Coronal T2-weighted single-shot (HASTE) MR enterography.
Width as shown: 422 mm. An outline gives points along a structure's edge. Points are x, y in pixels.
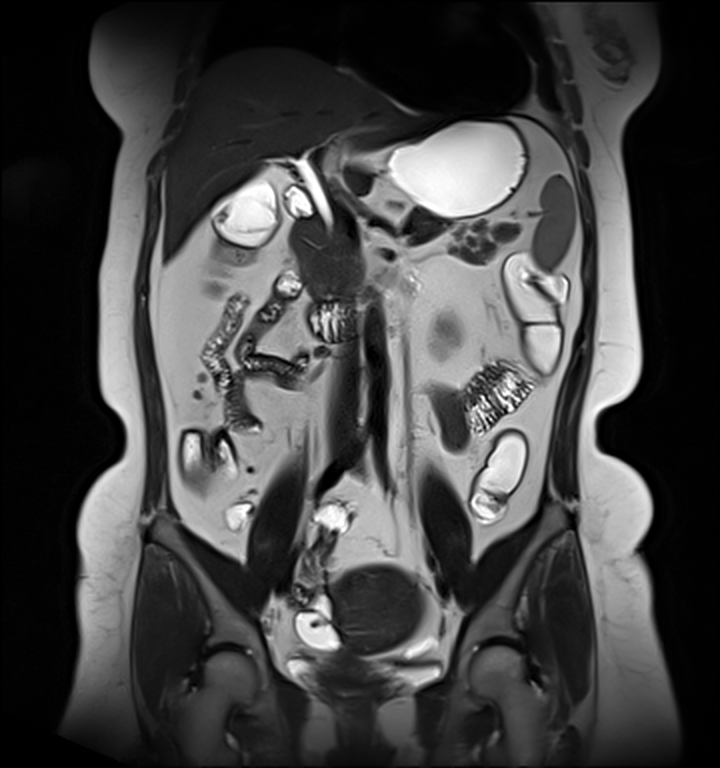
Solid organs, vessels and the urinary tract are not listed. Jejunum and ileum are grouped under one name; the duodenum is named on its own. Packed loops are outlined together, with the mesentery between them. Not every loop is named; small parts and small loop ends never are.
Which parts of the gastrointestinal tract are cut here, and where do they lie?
Seen on this image: the stomach, the duodenum, the small bowel on both sides, the cecum on the right side, the ascending colon on the right side, the descending colon on the left side and the sigmoid colon on both sides.
The stomach lies at outline (450, 118) (515, 122) (529, 146) (531, 159) (521, 187) (503, 207) (471, 221) (428, 211) (400, 193) (386, 177) (386, 158) (392, 148) (429, 136).
Duodenum, 2 separate parts: outline (290, 184) (305, 186) (311, 194) (315, 213) (305, 221) (296, 221) (282, 207) (282, 194); outline (312, 302) (337, 302) (347, 308) (353, 316) (353, 335) (341, 343) (312, 337) (304, 325) (304, 310).
Small bowel, 4 separate parts: outline (286, 266) (303, 280) (303, 293) (289, 302) (287, 313) (255, 351) (289, 360) (298, 350) (325, 346) (331, 355) (325, 360) (323, 371) (299, 391) (280, 389) (263, 377) (245, 382) (245, 399) (265, 427) (257, 433) (227, 434) (239, 454) (239, 473) (228, 477) (214, 467) (206, 439) (206, 434) (224, 421) (222, 398) (198, 358) (204, 340) (218, 323) (224, 300) (236, 292) (251, 294) (253, 303) (245, 310) (243, 328) (248, 316) (272, 291) (274, 276), excluding the area inside outline (236, 336) (237, 336) (237, 339) (235, 340) (235, 345) (231, 348) (231, 355) (235, 358) (235, 361) (237, 362) (237, 365) (239, 366) (239, 369) (237, 371) (234, 371) (232, 369) (232, 366) (230, 365) (230, 362) (228, 361) (228, 358) (226, 357) (226, 354) (224, 352) (230, 347) (230, 344) (232, 343) (232, 340); outline (252, 488) (257, 490) (257, 497) (253, 500) (255, 515) (241, 531) (232, 533) (222, 523) (222, 508); outline (302, 548) (309, 548) (327, 570) (327, 593) (333, 600) (333, 625) (341, 636) (341, 649) (337, 653) (320, 653) (292, 631) (292, 616) (300, 606) (292, 595) (288, 574); outline (498, 358) (527, 364) (541, 378) (541, 385) (534, 387) (513, 413) (504, 415) (495, 429) (474, 435) (461, 455) (446, 455) (436, 418) (422, 397) (424, 386) (439, 380) (448, 388) (459, 390) (482, 364).
The cecum is seen at outline (182, 428) (201, 428) (205, 432) (207, 455) (213, 460) (211, 475) (197, 485) (188, 483) (178, 471) (178, 440).
The ascending colon lies at outline (256, 178) (265, 178) (279, 198) (281, 221) (277, 231) (265, 247) (253, 250) (255, 259) (249, 265) (224, 263) (227, 271) (214, 275) (206, 269) (212, 260) (220, 263) (212, 251) (218, 238) (210, 214) (236, 186).
The descending colon lies in 2 separate regions: outline (504, 428) (517, 428) (527, 438) (529, 457) (515, 493) (500, 499) (472, 485) (472, 480) (486, 463) (486, 454) (492, 447) (490, 440); outline (508, 252) (525, 252) (548, 272) (569, 276) (569, 299) (565, 303) (555, 302) (565, 339) (553, 375) (536, 373) (522, 355) (520, 326) (506, 305) (500, 283) (500, 262).
The sigmoid colon appears in 2 parts: outline (326, 500) (345, 502) (353, 510) (353, 523) (345, 533) (337, 536) (331, 557) (320, 563) (316, 554) (310, 551) (310, 546) (320, 537) (320, 524) (310, 517) (310, 512); outline (470, 484) (489, 492) (496, 500) (507, 502) (507, 509) (497, 523) (482, 527) (472, 517) (468, 509).